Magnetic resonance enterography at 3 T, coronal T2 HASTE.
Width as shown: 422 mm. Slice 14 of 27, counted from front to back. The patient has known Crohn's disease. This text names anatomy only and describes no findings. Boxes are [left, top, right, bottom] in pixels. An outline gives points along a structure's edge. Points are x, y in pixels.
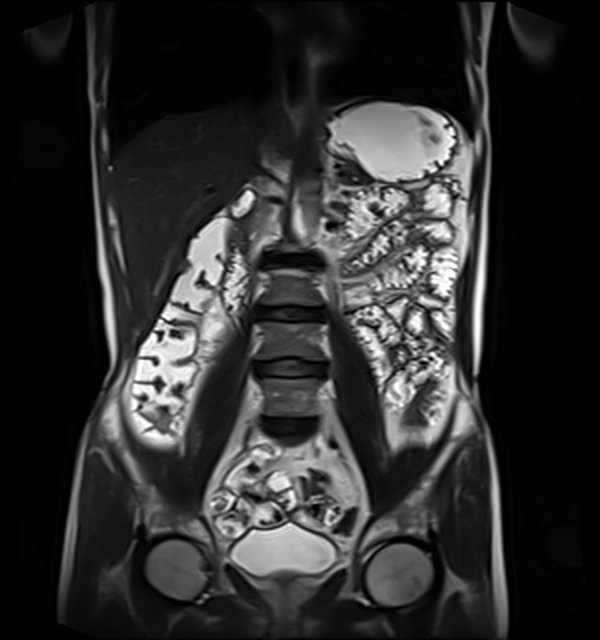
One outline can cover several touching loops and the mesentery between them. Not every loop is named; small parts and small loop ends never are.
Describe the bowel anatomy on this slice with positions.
The slice passes through the stomach on the patient's left, the duodenum on the patient's right, the small intestine (jejunum and ileum) on both sides of the midline, the cecum on the patient's right, the ascending colon on the patient's right, the transverse colon on the patient's right, the descending colon on the patient's left and the sigmoid colon.
The stomach occupies box [324, 100, 459, 183].
The duodenum lies at outline 242,188 253,188 257,192 257,201 253,211 239,220 245,226 245,237 249,244 249,303 241,312 239,325 236,327 220,303 216,286 224,269 224,256 232,225 226,208.
The small intestine (jejunum and ileum) lies in 2 separate regions: outline 256,444 269,444 281,452 277,459 263,468 262,476 274,470 285,472 304,502 314,498 333,498 337,502 337,519 327,527 320,525 308,529 286,521 279,527 254,527 239,539 224,537 214,525 210,498 238,456; box [340, 180, 459, 419].
Cecum: box [130, 384, 181, 445].
The ascending colon is seen at outline 216,214 223,214 231,220 227,249 221,275 215,289 209,290 201,320 201,341 195,354 199,371 193,385 185,392 182,407 180,400 167,391 150,397 142,391 139,383 132,383 132,364 138,344 150,331 168,299 174,278 186,269 186,250 190,240.
The transverse colon is seen at outline 210,290 215,290 215,297 221,306 225,333 213,359 206,361 200,355 200,346 202,320 208,307.
The descending colon lies at outline 430,380 437,382 435,389 425,399 422,399 419,402 417,409 414,409 410,404 420,395 422,388.
The sigmoid colon lies in 2 separate regions: box [298, 468, 331, 501]; box [330, 506, 357, 537].